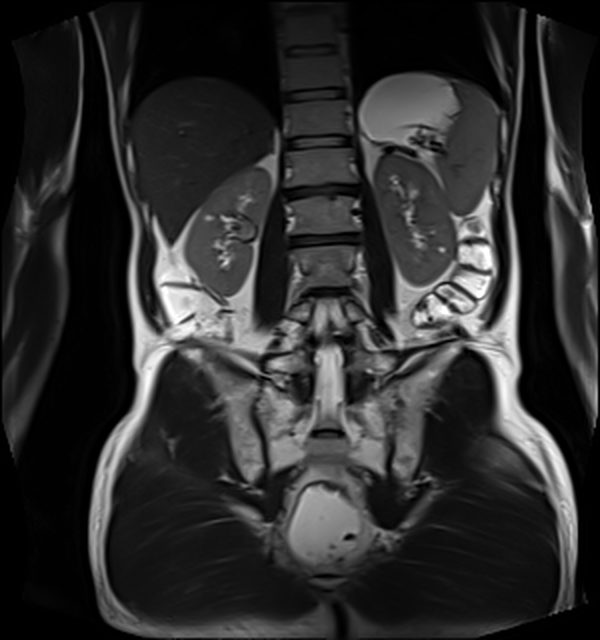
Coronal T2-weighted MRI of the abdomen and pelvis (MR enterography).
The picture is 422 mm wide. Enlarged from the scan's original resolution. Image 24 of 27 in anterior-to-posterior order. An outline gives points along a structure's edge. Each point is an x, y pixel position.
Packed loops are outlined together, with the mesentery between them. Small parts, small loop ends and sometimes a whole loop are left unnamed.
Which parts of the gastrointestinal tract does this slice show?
The slice passes through the stomach on the left side, the cecum on the right side, the ascending colon on the right side, the descending colon on the left side and the rectum.
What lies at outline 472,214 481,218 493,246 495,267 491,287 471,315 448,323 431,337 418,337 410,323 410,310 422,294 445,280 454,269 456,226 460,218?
Descending colon.
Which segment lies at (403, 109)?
Stomach.
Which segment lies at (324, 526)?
Rectum.
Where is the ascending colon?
Outline 182,266 189,270 191,279 209,292 220,306 225,306 225,309 211,315 178,319 168,325 158,297 158,284 168,270 179,270.